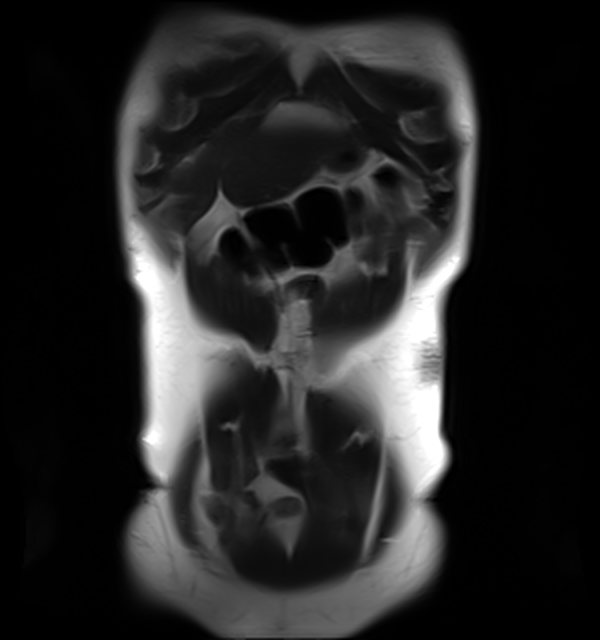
Coronal T2-weighted single-shot (HASTE) MR enterography.
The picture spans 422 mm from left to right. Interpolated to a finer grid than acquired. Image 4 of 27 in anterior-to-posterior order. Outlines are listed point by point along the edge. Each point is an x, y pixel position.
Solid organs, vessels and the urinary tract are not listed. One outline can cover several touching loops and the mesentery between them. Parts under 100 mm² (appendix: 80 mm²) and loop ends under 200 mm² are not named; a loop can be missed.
The stomach lies at outline (344, 144) (361, 146) (365, 150) (365, 161) (353, 171) (334, 173) (326, 167) (326, 158).
The small intestine appears in 3 parts: outline (246, 450) (253, 454) (259, 470) (255, 479) (245, 488) (255, 494) (259, 504) (257, 507) (248, 505) (235, 489) (216, 489) (212, 485) (212, 468) (216, 460) (226, 454) (235, 454) (241, 458); outline (286, 496) (297, 498) (299, 511) (282, 517) (272, 509) (272, 504); outline (302, 276) (317, 276) (323, 284) (321, 293) (315, 297) (304, 297) (295, 287) (290, 287) (295, 286) (296, 278).
The transverse colon lies in 2 separate regions: outline (312, 186) (331, 186) (340, 192) (346, 188) (359, 188) (365, 196) (363, 211) (349, 218) (349, 241) (333, 252) (327, 265) (290, 267) (281, 273) (260, 273) (252, 277) (230, 269) (218, 259) (216, 240) (224, 228) (237, 226) (245, 234) (242, 216) (248, 210) (291, 204) (300, 192); outline (382, 164) (395, 166) (405, 178) (395, 197) (384, 193) (372, 179) (374, 170).
The sigmoid colon occupies outline (274, 458) (297, 458) (305, 468) (303, 481) (297, 487) (292, 487) (270, 475) (266, 462).